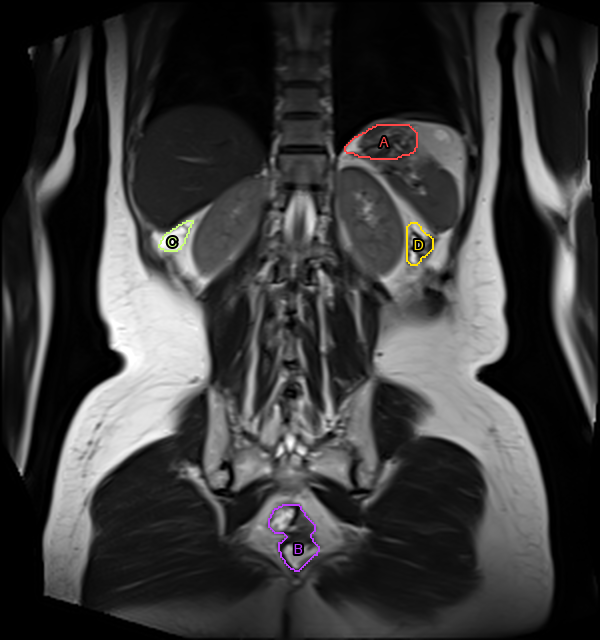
Bowel MRI (enterography), T2-weighted, coronal plane, with lettered outlines.
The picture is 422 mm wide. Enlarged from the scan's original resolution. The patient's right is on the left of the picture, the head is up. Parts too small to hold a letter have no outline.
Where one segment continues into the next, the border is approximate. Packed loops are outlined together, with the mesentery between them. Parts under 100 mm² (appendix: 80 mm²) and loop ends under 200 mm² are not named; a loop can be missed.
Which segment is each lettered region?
A: stomach
B: rectum
C: ascending colon
D: descending colon